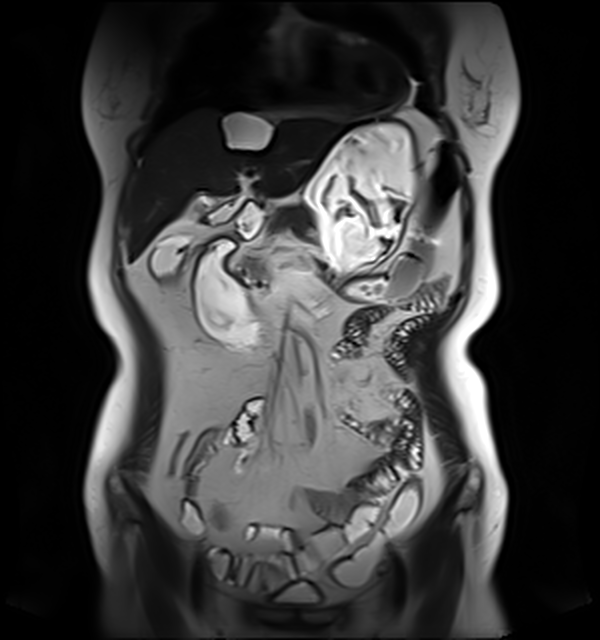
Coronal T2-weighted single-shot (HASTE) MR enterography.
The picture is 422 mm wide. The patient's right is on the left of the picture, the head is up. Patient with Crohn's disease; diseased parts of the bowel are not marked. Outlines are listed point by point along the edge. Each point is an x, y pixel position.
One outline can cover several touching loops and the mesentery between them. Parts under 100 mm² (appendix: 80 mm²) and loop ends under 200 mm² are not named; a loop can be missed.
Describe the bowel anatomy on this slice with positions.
The stomach lies in 2 separate regions: outline (218, 236) (235, 238) (239, 244) (239, 249) (229, 258) (229, 271) (251, 288) (253, 311) (261, 324) (259, 345) (251, 351) (226, 349) (204, 335) (192, 321) (190, 278) (194, 258) (204, 249) (204, 242); outline (380, 118) (403, 120) (415, 134) (421, 164) (415, 201) (407, 216) (399, 249) (375, 271) (352, 275) (341, 285) (332, 287) (324, 277) (326, 258) (322, 255) (320, 236) (314, 229) (314, 216) (302, 203) (300, 192) (338, 136) (358, 124).
Duodenum: outline (248, 198) (263, 206) (265, 225) (255, 237) (240, 239) (234, 233) (234, 224) (236, 214) (242, 209) (242, 202).
The small intestine lies in 5 separate regions: outline (252, 396) (267, 398) (271, 411) (255, 422) (255, 437) (249, 445) (220, 447) (199, 472) (193, 499) (201, 508) (207, 529) (203, 539) (194, 539) (180, 525) (180, 502) (186, 495) (186, 482) (182, 477) (184, 460) (202, 430) (227, 428) (240, 411) (244, 400); outline (394, 388) (409, 388) (419, 402) (423, 467) (398, 483) (389, 494) (381, 519) (373, 531) (357, 545) (330, 557) (317, 571) (292, 581) (279, 591) (252, 591) (241, 585) (218, 581) (210, 573) (204, 557) (208, 546) (227, 548) (232, 554) (249, 556) (254, 562) (263, 562) (280, 549) (280, 544) (273, 539) (256, 537) (246, 541) (242, 537) (246, 524) (259, 522) (289, 526) (305, 542) (312, 532) (326, 523) (312, 511) (310, 498) (301, 491) (294, 493) (294, 490) (329, 492) (339, 498) (352, 478) (363, 474) (376, 458) (388, 451) (387, 447) (374, 445) (342, 425) (338, 421) (338, 412) (345, 410) (362, 422) (397, 418) (400, 410) (386, 399) (388, 390); outline (212, 500) (217, 500) (229, 516) (225, 533) (216, 531) (210, 525); outline (372, 304) (391, 306) (391, 311) (371, 326) (363, 355) (359, 359) (334, 361) (330, 357) (330, 350) (342, 337) (344, 320) (354, 310); outline (438, 278) (447, 278) (445, 297) (437, 311) (413, 334) (409, 342) (407, 357) (411, 369) (409, 381) (404, 381) (386, 363) (382, 350) (392, 330) (410, 315) (409, 311) (400, 309) (400, 304) (418, 288) (423, 288) (426, 282) (433, 282).
The appendix occupies outline (184, 432) (189, 432) (191, 435) (187, 438) (185, 447) (179, 452) (177, 475) (170, 477) (168, 475) (168, 458).
Transverse colon, 5 separate parts: outline (172, 234) (187, 234) (191, 238) (189, 255) (175, 279) (160, 283) (150, 275) (146, 260) (156, 242); outline (244, 194) (247, 197) (241, 202) (241, 209) (225, 223) (206, 225) (198, 221) (220, 202); outline (250, 254) (252, 260) (259, 260) (265, 268) (265, 287) (248, 283) (236, 273) (236, 262) (242, 256); outline (418, 238) (421, 238) (426, 244) (435, 246) (435, 257) (425, 285) (418, 287) (409, 297) (399, 303) (352, 303) (344, 299) (339, 293) (332, 291) (316, 275) (318, 264) (310, 255) (323, 262) (323, 277) (327, 285) (337, 288) (352, 276) (383, 272) (390, 265) (390, 262) (412, 243) (412, 240); outline (442, 138) (447, 138) (455, 146) (455, 155) (459, 162) (459, 185) (445, 221) (437, 228) (437, 237) (428, 239) (425, 233) (416, 233) (416, 226) (426, 178) (434, 169).
The sigmoid colon is seen at outline (410, 476) (419, 476) (423, 480) (423, 503) (419, 513) (395, 539) (387, 542) (383, 555) (373, 562) (369, 579) (363, 585) (338, 587) (328, 577) (328, 566) (338, 556) (353, 552) (362, 540) (386, 521) (394, 494).